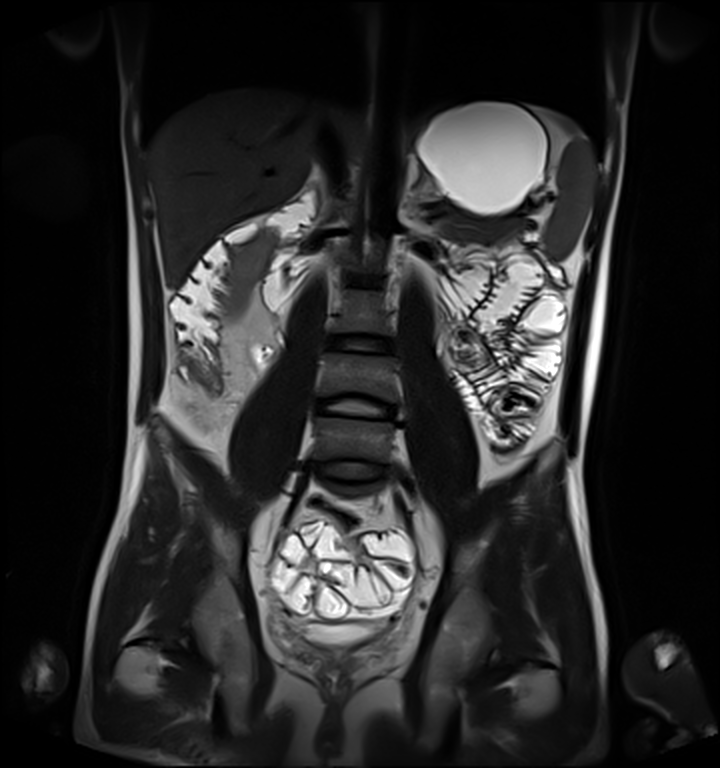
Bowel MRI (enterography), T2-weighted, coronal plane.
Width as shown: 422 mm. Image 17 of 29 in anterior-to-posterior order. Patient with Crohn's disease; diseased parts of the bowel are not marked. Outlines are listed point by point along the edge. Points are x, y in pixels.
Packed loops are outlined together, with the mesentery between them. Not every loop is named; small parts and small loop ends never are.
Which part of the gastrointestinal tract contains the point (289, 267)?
Duodenum.
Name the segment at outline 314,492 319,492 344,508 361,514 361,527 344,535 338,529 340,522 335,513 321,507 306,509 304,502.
Sigmoid colon.
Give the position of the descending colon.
Outline 500,424 509,430 512,446 527,440 519,451 509,455 494,455 490,451 486,434; outline 538,244 542,254 553,258 565,270 569,282 565,297 550,285 544,266 534,257 532,250.
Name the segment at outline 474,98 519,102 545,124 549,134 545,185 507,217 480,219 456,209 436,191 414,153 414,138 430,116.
Stomach.
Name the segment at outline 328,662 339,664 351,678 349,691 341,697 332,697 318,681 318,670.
Rectum.
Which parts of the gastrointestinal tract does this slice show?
The slice passes through the stomach on the patient's left, the duodenum, the small bowel on both sides of the midline, the ascending colon on the patient's right, the descending colon on the patient's left, the sigmoid colon and the rectum.